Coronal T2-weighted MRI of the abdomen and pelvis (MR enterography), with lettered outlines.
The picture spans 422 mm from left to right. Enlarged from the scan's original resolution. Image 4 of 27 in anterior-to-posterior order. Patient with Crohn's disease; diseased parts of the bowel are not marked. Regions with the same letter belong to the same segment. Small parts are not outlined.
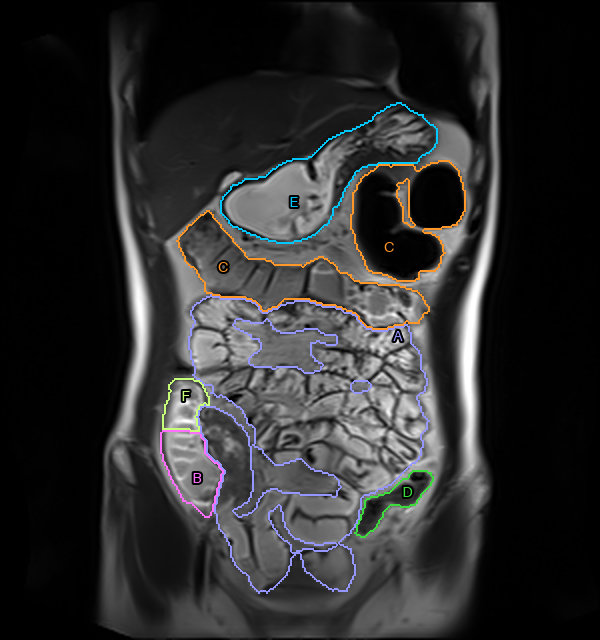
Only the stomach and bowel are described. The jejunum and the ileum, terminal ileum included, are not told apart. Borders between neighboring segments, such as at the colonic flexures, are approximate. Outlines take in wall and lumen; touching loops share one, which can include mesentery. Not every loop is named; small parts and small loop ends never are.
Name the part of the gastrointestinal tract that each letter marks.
A: small intestine (jejunum and ileum)
B: cecum
C: transverse colon
D: sigmoid colon
E: stomach
F: ascending colon